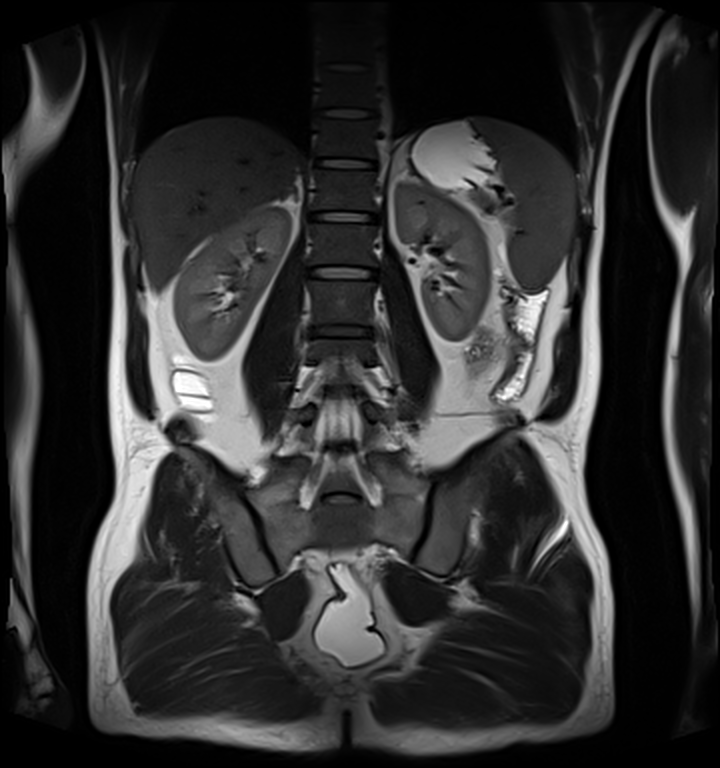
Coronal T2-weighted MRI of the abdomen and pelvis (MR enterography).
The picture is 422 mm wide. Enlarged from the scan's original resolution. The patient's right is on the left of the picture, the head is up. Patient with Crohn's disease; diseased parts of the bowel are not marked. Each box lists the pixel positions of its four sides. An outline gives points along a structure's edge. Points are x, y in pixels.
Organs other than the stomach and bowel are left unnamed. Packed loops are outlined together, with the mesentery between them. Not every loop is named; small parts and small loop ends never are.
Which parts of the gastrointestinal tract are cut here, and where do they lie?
Seen on this image: the stomach on the left side, the small bowel on the left side, the ascending colon on the right side, the descending colon on the left side, the sigmoid colon and the rectum.
The stomach occupies box left=408, top=118, right=499, bottom=193.
Small bowel: box left=464, top=330, right=497, bottom=371.
Ascending colon: box left=168, top=352, right=215, bottom=423.
The descending colon is seen at outline (500, 266) (505, 268) (520, 290) (537, 292) (547, 288) (551, 295) (543, 312) (527, 391) (511, 403) (496, 405) (490, 401) (490, 390) (504, 371) (508, 345) (500, 286) (496, 281) (496, 268).
The sigmoid colon occupies box left=326, top=562, right=369, bottom=597.
The rectum lies at box left=312, top=594, right=387, bottom=669.